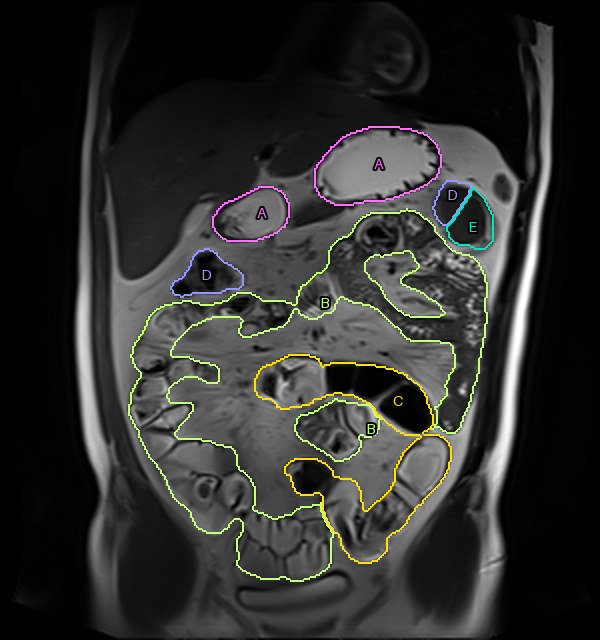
Coronal T2-weighted single-shot (HASTE) MR enterography, with regions outlined and lettered.
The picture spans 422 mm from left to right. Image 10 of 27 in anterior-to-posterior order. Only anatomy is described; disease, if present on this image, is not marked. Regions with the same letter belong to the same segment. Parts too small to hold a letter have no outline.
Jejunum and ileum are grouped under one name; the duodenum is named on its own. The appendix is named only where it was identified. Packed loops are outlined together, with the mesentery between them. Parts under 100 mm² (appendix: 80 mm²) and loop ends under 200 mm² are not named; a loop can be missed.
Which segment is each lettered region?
A: stomach
B: small intestine
C: sigmoid colon
D: transverse colon
E: descending colon